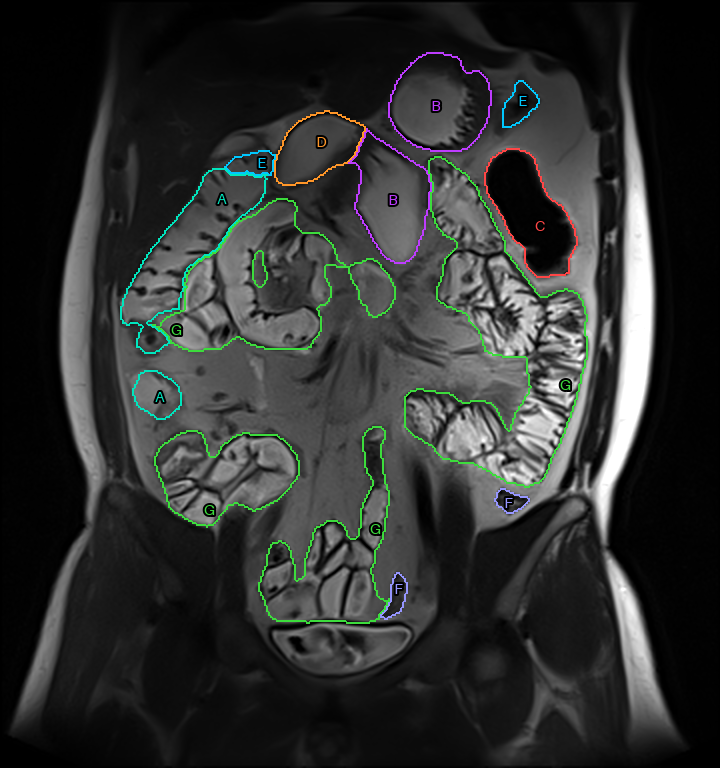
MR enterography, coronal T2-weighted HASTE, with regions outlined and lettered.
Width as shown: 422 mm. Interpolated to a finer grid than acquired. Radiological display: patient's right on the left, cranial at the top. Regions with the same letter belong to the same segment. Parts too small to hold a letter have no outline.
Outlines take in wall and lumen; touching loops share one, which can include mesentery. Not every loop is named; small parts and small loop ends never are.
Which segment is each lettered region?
A: ascending colon
B: stomach
C: descending colon
D: duodenum
E: transverse colon
F: sigmoid colon
G: small intestine